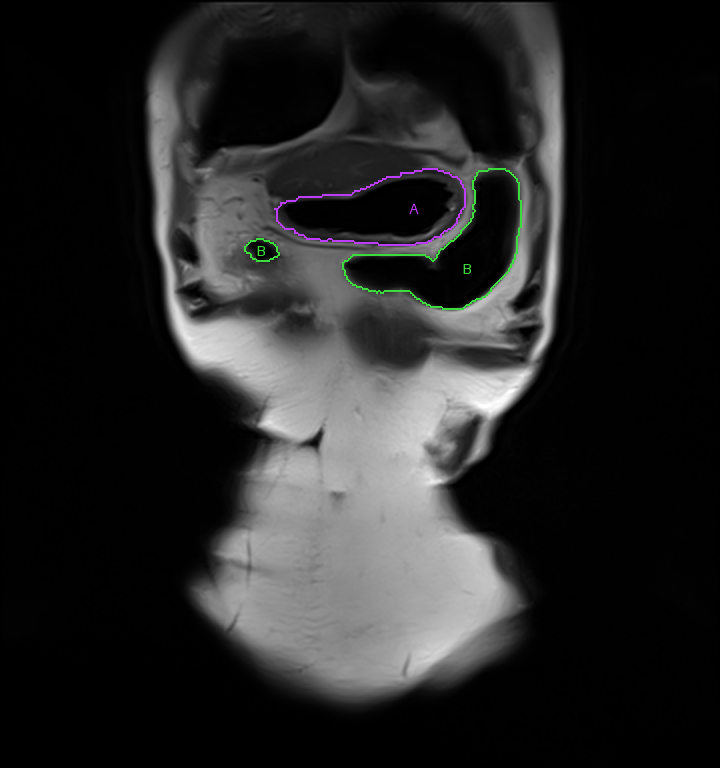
Bowel MRI (enterography), T2-weighted, coronal plane, with regions outlined and lettered.
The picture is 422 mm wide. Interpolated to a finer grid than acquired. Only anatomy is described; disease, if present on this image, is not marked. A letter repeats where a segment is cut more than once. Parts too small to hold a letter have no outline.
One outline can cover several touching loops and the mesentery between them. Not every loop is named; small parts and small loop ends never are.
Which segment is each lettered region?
A: stomach
B: transverse colon